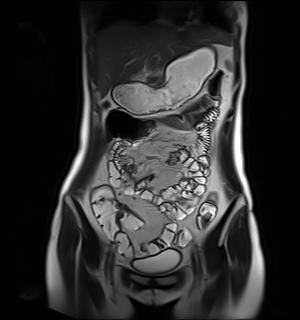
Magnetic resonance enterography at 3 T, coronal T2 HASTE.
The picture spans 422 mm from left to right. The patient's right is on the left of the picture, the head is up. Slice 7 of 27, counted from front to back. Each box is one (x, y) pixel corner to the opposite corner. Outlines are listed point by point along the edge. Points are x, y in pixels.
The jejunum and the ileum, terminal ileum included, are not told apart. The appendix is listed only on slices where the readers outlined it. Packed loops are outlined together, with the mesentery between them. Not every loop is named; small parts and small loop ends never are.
This slice shows the stomach on both sides of the midline, the small intestine on both sides of the midline, the cecum to the right of the midline, the ascending colon to the right of the midline, the transverse colon on both sides of the midline and the sigmoid colon to the left of the midline.
The stomach is seen at outline 202,45 210,45 215,48 217,52 216,67 205,81 201,90 180,107 173,110 136,115 122,108 113,101 110,93 115,84 122,81 136,80 155,88 160,87 164,83 163,70 166,64 177,56.
The small intestine is seen at outline 219,105 219,114 215,120 214,127 210,132 210,174 207,177 205,184 206,190 196,205 194,211 177,222 178,227 172,241 173,245 164,248 155,254 141,257 128,258 121,255 117,252 115,243 115,237 119,230 116,217 119,210 117,206 118,201 125,204 144,221 144,224 136,230 123,230 133,245 146,243 156,238 160,234 164,225 168,221 168,219 165,214 161,212 152,203 146,201 138,195 126,195 120,188 116,188 111,185 108,180 107,170 107,153 112,142 110,141 116,138 135,141 144,137 141,139 141,143 138,146 127,147 126,153 134,160 136,164 142,164 142,167 133,176 135,180 138,181 153,174 153,178 147,183 146,186 151,188 154,194 158,194 162,189 172,186 179,181 181,178 179,172 187,171 187,169 179,161 172,165 166,163 170,152 175,151 177,145 189,146 195,143 197,132 193,128 203,119 208,110.
The cecum is seen at outline 112,214 115,214 116,222 118,225 118,230 114,237 114,242 107,237 103,229 97,223 94,217 95,216 104,216.
The ascending colon occupies box (89, 184) to (118, 216).
The transverse colon occupies outline 219,69 223,71 220,87 220,100 216,106 212,106 208,109 202,118 192,128 188,130 181,130 158,123 153,131 139,139 130,140 120,137 113,138 109,141 105,139 104,123 109,110 117,108 135,118 145,119 163,115 179,114 208,92 207,84.
The sigmoid colon appears in 2 parts: box (173, 227) to (193, 248); box (195, 192) to (217, 230).